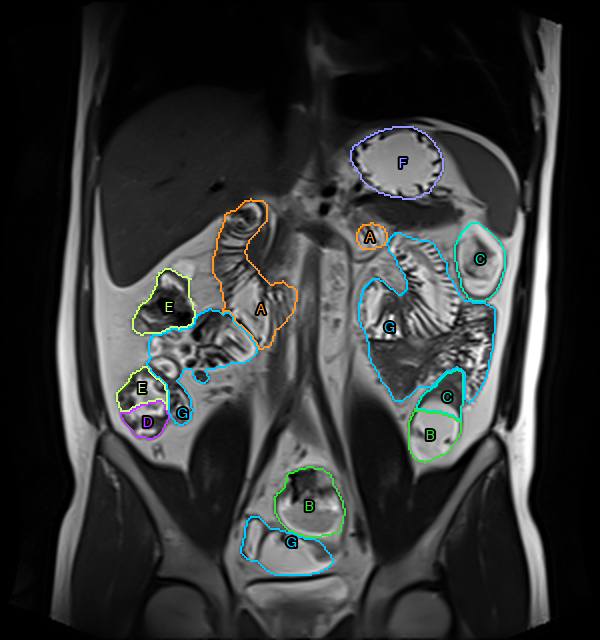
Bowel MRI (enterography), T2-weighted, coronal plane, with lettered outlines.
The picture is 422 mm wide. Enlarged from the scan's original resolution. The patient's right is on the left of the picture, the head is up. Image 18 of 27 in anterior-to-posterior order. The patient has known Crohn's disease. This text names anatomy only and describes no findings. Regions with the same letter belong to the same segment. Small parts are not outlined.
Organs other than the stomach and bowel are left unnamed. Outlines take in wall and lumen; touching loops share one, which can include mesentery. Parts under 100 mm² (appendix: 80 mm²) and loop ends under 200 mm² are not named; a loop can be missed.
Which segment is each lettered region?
A: duodenum
B: sigmoid colon
C: descending colon
D: cecum
E: ascending colon
F: stomach
G: small bowel